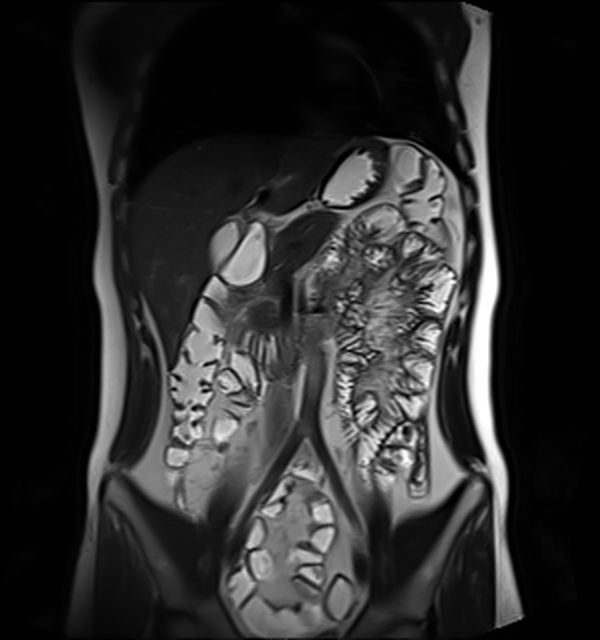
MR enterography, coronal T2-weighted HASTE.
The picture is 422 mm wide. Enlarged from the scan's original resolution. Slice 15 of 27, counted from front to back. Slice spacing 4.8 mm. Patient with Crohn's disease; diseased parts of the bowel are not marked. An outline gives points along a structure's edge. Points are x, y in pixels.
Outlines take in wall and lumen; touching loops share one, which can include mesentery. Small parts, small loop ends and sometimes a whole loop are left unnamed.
The stomach occupies outline (374, 140) (387, 144) (387, 173) (379, 191) (351, 209) (324, 207) (318, 199) (318, 192) (338, 158) (350, 148).
The duodenum lies in 3 separate regions: outline (252, 220) (263, 222) (267, 228) (267, 267) (253, 285) (234, 289) (224, 285) (216, 272) (236, 249); outline (224, 300) (244, 324) (258, 332) (279, 332) (284, 336) (299, 332) (299, 337) (291, 347) (280, 339) (277, 344) (277, 359) (271, 365) (260, 365) (226, 337) (224, 322) (218, 315) (218, 308); outline (346, 228) (353, 230) (353, 239) (343, 248) (345, 263) (333, 292) (333, 305) (337, 314) (335, 327) (327, 337) (319, 341) (308, 341) (302, 335) (302, 330) (308, 320) (322, 313) (318, 292) (314, 287) (318, 256) (330, 243) (332, 236) (338, 230).
The jejunum/ileum appears in 3 parts: outline (234, 348) (261, 366) (269, 381) (265, 393) (241, 418) (227, 445) (220, 449) (212, 439) (212, 422) (224, 403) (224, 396) (218, 391) (214, 378) (228, 352); outline (296, 462) (309, 464) (315, 470) (315, 481) (298, 479) (287, 496) (285, 509) (277, 517) (263, 518) (267, 526) (263, 547) (273, 558) (273, 571) (267, 579) (257, 582) (257, 593) (272, 606) (293, 606) (304, 599) (292, 585) (296, 566) (288, 561) (288, 552) (298, 542) (305, 542) (310, 537) (312, 516) (308, 511) (308, 500) (314, 494) (323, 494) (333, 506) (337, 526) (335, 541) (325, 554) (325, 581) (317, 596) (323, 619) (313, 633) (299, 639) (262, 639) (252, 635) (240, 621) (228, 599) (226, 578) (244, 555) (242, 542) (250, 518) (258, 513) (260, 502) (278, 478); outline (376, 204) (393, 204) (405, 225) (437, 246) (445, 256) (445, 263) (457, 274) (457, 285) (443, 318) (433, 381) (427, 390) (427, 407) (415, 420) (415, 459) (411, 471) (398, 471) (393, 485) (385, 491) (362, 481) (356, 469) (352, 442) (346, 435) (346, 422) (334, 401) (338, 353) (334, 339) (338, 319) (336, 298) (338, 292) (358, 275) (355, 267) (346, 267) (344, 249) (354, 239) (354, 230) (340, 228), not counting the area inside outline (390, 270) (393, 273) (387, 282) (389, 291) (396, 298) (409, 296) (411, 299) (393, 318) (397, 369) (389, 376) (387, 399) (380, 401) (375, 391) (356, 391) (356, 386) (368, 375) (370, 368) (381, 364) (384, 359) (384, 354) (372, 347) (366, 339) (366, 326) (370, 319) (366, 300) (372, 286).
Appendix: outline (182, 470) (185, 472) (185, 481) (183, 482) (183, 505) (189, 512) (189, 519) (187, 521) (184, 519) (183, 515) (180, 517) (174, 513) (174, 498) (176, 497) (178, 478) (180, 477) (180, 472).
The ascending colon lies at outline (214, 274) (227, 290) (227, 297) (213, 306) (225, 330) (223, 357) (213, 378) (213, 399) (201, 420) (203, 433) (193, 446) (189, 463) (181, 469) (174, 469) (164, 461) (172, 425) (172, 400) (168, 397) (166, 378) (178, 359) (196, 300) (204, 291) (208, 278).
The transverse colon is seen at outline (394, 144) (413, 144) (429, 156) (429, 161) (423, 166) (419, 177) (404, 187) (399, 195) (394, 191) (394, 174) (390, 161) (390, 148).
The descending colon appears in 2 parts: outline (430, 156) (443, 168) (447, 180) (443, 219) (451, 238) (449, 257) (435, 243) (410, 229) (400, 213) (400, 194) (420, 177); outline (424, 408) (427, 408) (425, 419) (429, 440) (429, 465) (425, 469) (418, 469) (414, 467) (418, 443) (416, 420).
The sigmoid colon appears in 2 parts: outline (336, 574) (347, 576) (355, 590) (355, 605) (343, 621) (332, 621) (322, 607) (326, 588); outline (428, 466) (431, 482) (429, 493) (421, 499) (412, 499) (408, 495) (408, 478) (414, 468) (425, 470).